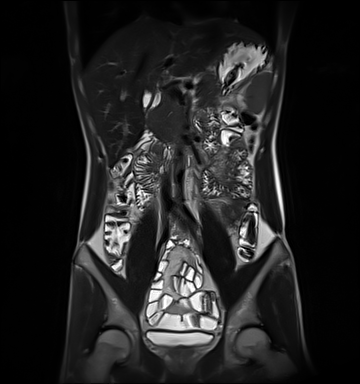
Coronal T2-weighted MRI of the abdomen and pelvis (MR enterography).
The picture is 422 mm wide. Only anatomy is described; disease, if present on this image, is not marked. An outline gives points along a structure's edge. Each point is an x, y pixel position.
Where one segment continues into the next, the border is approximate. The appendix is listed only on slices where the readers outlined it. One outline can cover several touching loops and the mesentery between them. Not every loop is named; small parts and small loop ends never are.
This slice shows the stomach on the left side, the duodenum on both sides, the small bowel on both sides, the cecum on the right side, the ascending colon on the right side, the transverse colon on both sides, the descending colon on the left side and the sigmoid colon.
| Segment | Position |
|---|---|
| stomach | outline 238,39 265,43 270,51 269,59 266,66 238,90 222,96 216,73 217,62 225,46 |
| duodenum | outline 146,128 151,130 157,139 162,140 172,148 172,158 170,159 170,163 162,172 160,171 160,165 163,164 165,161 164,146 161,144 152,145 150,152 154,154 155,156 153,158 153,162 149,162 149,164 147,165 138,164 130,155 126,154 130,151; outline 145,89 161,94 161,101 159,105 151,109 142,105 141,94; outline 198,103 207,110 205,124 206,130 202,138 196,133 192,123 193,113 |
| small bowel | outline 133,165 147,168 153,173 153,176 157,183 157,187 153,191 152,198 143,211 139,211 134,205 130,206 135,199 135,186 132,172; outline 173,234 177,234 181,238 188,238 190,244 188,247 177,244 168,253 168,264 162,274 162,292 169,294 175,300 180,298 180,295 173,288 171,278 178,272 184,261 194,266 196,256 198,256 199,263 203,270 203,283 200,288 187,297 190,306 187,310 195,315 204,315 217,321 217,327 211,330 159,328 150,325 145,316 145,308 152,279 164,251 165,244; outline 208,106 214,108 221,123 222,128 219,134 219,140 222,150 219,156 221,157 230,147 233,140 241,135 248,149 247,159 252,168 252,198 256,204 253,202 247,204 246,210 239,220 238,229 234,232 230,229 222,214 221,199 207,199 200,193 200,175 208,164 208,159 201,148 201,143 207,130 208,110 206,107, not counting the area inside outline 218,165 221,167 221,173 218,175 215,172 215,169 |
| cecum | outline 105,252 111,253 115,256 121,256 123,263 120,270 116,271 112,269 |
| ascending colon | outline 109,176 114,183 115,202 120,206 127,205 130,208 128,212 128,220 131,225 129,231 130,238 124,246 122,255 115,255 111,252 104,251 103,225 108,197 |
| transverse colon | outline 123,155 131,157 129,170 132,173 134,186 134,199 131,205 120,205 116,202 115,183 109,174 109,169; outline 226,103 237,107 243,117 242,122 245,125 242,126 242,130 238,136 232,139 227,146 223,145 220,140 222,132 228,128 221,120 219,114 221,107 |
| descending colon | outline 250,203 256,205 259,213 257,243 253,250 242,245 239,246 238,244 240,220 246,212 247,206; outline 251,122 257,124 257,128 253,133 254,148 251,154 247,143 248,140 242,133 243,126 248,125 |
| sigmoid colon | outline 199,290 213,291 215,293 220,311 218,319 216,320 208,315 202,314 191,307 188,297; outline 240,246 253,251 254,254 249,260 244,261 238,256 237,249 |